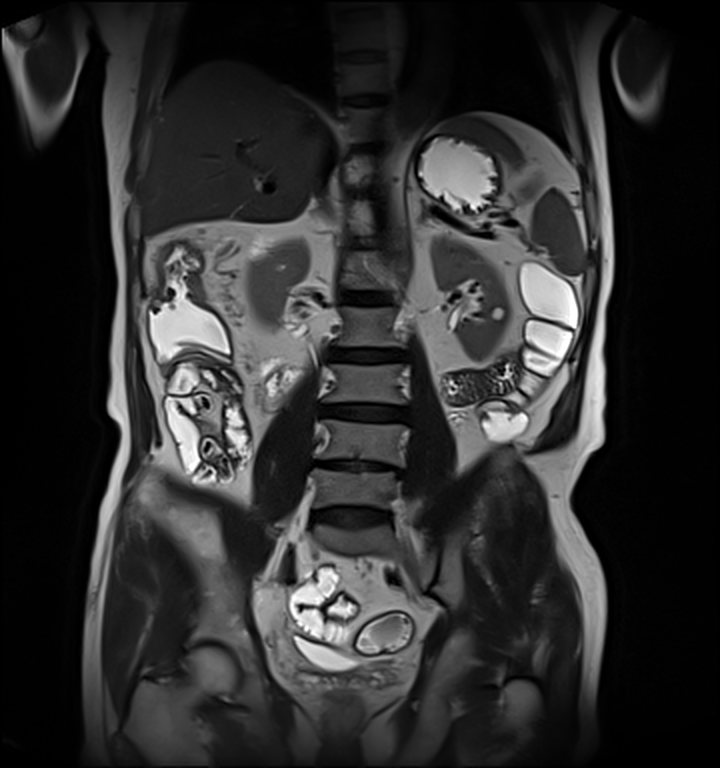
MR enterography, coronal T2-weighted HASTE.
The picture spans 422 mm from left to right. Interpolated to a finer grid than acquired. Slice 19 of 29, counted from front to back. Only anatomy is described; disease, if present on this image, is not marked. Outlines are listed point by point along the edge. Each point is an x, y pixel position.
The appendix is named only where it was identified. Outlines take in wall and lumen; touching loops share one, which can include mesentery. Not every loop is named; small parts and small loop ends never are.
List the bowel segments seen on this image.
Seen on this image: the stomach on the left side, the jejunum/ileum on both sides, the cecum on the right side, the ascending colon on the right side, the descending colon on the left side and the sigmoid colon.
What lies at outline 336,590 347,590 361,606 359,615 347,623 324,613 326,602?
Sigmoid colon.
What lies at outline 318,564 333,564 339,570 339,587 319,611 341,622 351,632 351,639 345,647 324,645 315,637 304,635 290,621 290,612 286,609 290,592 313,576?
Jejunum/ileum.
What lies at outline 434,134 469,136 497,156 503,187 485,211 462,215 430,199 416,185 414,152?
Stomach.
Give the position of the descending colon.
Outline 524,260 537,260 571,282 579,300 579,327 565,365 525,412 529,416 527,429 509,441 490,443 474,408 482,400 503,398 516,387 520,375 518,348 522,345 522,324 528,315 516,289 516,270.